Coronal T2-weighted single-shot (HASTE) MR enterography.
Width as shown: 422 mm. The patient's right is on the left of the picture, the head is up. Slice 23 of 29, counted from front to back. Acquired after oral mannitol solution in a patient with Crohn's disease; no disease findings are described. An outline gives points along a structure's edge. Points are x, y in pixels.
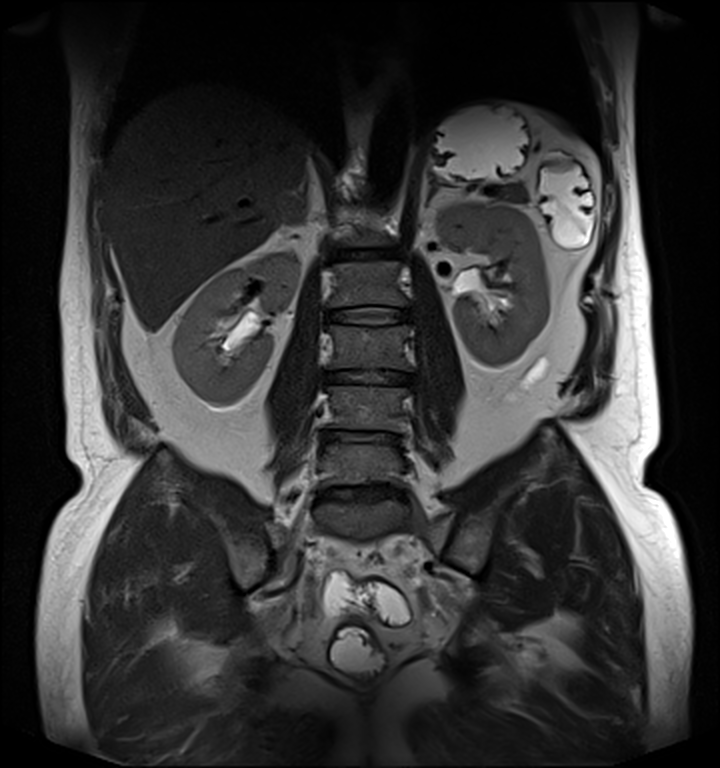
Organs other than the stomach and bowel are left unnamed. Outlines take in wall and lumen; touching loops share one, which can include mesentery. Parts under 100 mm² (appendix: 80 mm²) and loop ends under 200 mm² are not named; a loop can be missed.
Seen on this image: the stomach on the left side, the transverse colon on the left side, the descending colon on the left side, the sigmoid colon and the rectum.
{"stomach": "outline (474, 102) (505, 102) (517, 108) (531, 128) (531, 151) (525, 165) (507, 179) (465, 185) (446, 183) (428, 169) (434, 128) (452, 110)", "transverse colon": "outline (552, 148) (567, 150) (574, 160) (587, 164) (589, 189) (548, 195) (538, 203) (534, 195) (536, 168) (540, 167) (540, 158) (546, 150)", "descending colon": "outline (540, 354) (549, 358) (549, 373) (527, 393) (515, 401) (506, 403) (506, 388) (509, 388) (518, 376) (526, 371) (528, 364); outline (586, 190) (595, 192) (595, 233) (591, 245) (583, 251) (552, 245) (536, 206) (548, 196)", "sigmoid colon": "outline (332, 568) (343, 568) (359, 583) (355, 603) (328, 617) (320, 613) (318, 594) (324, 576)", "rectum": "outline (348, 614) (361, 616) (377, 630) (375, 635) (383, 642) (389, 658) (387, 671) (367, 687) (352, 683) (324, 657) (334, 626); outline (370, 574) (393, 582) (401, 595) (409, 598) (413, 617) (407, 627) (384, 629) (367, 611) (356, 607) (360, 578)"}